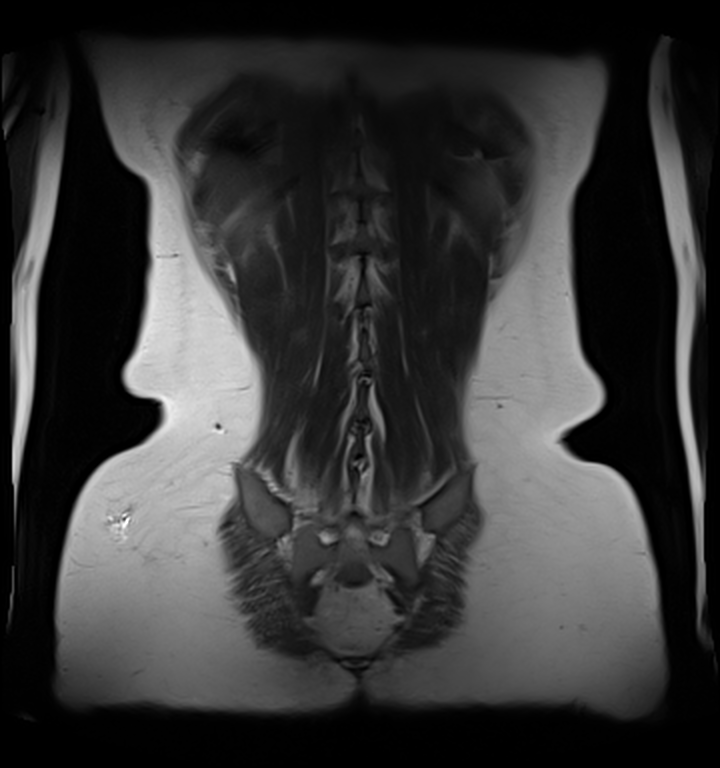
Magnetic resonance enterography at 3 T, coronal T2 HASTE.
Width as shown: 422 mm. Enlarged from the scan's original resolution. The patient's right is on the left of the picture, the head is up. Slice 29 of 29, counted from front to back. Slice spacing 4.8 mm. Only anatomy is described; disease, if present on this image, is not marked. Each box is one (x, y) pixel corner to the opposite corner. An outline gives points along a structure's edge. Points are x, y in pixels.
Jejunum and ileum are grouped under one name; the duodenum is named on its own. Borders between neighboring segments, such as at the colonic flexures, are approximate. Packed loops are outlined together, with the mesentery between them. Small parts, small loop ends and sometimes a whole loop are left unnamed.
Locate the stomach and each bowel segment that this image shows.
No stomach, small bowel, colon or rectum is identified on this slice.